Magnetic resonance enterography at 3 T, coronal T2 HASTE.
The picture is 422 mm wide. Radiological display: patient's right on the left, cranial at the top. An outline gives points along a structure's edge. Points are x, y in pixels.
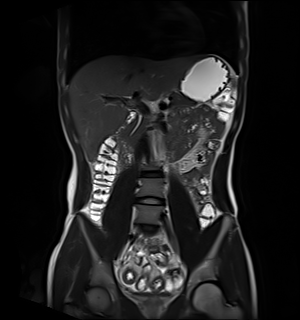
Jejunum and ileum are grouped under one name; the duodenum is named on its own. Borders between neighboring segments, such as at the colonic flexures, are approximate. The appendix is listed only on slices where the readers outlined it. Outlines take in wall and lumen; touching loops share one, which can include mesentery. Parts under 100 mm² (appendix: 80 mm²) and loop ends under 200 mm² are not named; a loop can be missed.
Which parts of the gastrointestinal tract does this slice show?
This slice shows the stomach to the left of the midline, the duodenum on both sides of the midline, the small intestine on both sides of the midline, the ascending colon to the right of the midline, the transverse colon to the left of the midline and the sigmoid colon to the left of the midline.
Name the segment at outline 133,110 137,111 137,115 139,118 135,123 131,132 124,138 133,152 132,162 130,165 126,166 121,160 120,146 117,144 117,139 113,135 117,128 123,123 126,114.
Duodenum.
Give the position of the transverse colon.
Outline 227,87 231,89 236,97 236,100 234,108 229,114 228,118 223,119 218,115 217,111 214,109 211,101 217,97.
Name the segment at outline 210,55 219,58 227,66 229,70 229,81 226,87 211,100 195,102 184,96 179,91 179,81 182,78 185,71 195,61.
Stomach.